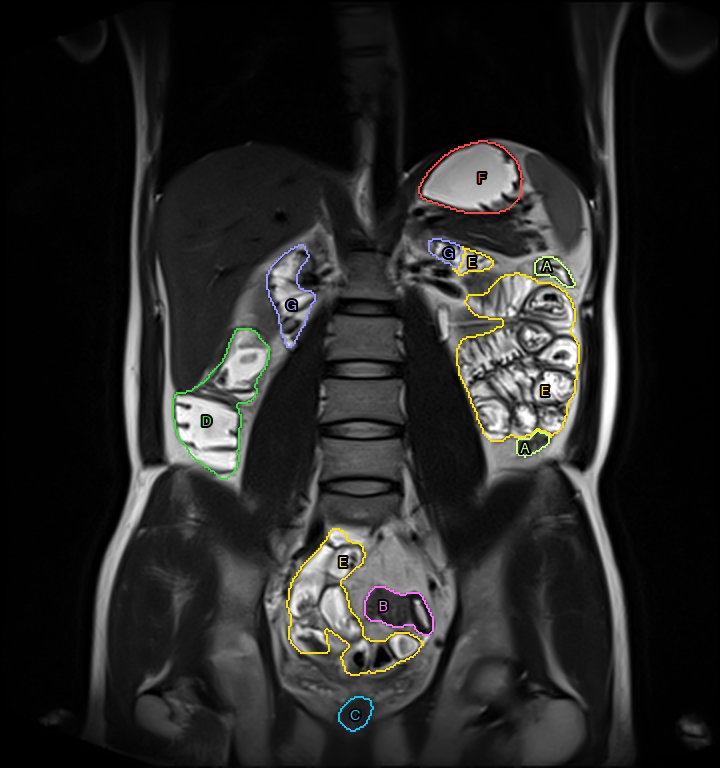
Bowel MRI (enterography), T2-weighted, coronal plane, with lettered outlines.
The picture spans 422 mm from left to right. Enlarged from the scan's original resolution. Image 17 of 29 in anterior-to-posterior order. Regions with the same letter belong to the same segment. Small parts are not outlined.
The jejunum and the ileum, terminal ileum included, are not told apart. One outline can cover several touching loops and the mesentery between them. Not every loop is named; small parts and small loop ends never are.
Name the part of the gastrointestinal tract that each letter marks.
A: descending colon
B: sigmoid colon
C: rectum
D: ascending colon
E: small intestine
F: stomach
G: duodenum